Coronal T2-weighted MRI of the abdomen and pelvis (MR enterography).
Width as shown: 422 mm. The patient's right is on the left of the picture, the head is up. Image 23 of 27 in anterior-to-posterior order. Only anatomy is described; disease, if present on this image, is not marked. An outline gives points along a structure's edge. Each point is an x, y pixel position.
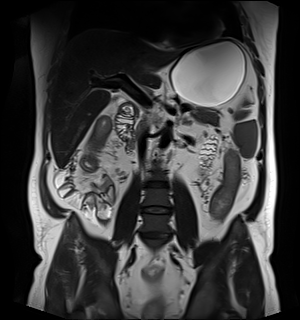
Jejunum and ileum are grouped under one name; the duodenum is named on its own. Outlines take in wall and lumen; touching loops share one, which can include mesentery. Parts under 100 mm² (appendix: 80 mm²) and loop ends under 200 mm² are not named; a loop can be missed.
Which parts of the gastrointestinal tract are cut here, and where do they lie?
This slice shows the stomach to the left of the midline, the duodenum to the right of the midline, the small intestine on both sides of the midline, the ascending colon to the right of the midline, the descending colon to the left of the midline, the sigmoid colon and the rectum.
The stomach lies at outline 221,39 230,39 234,41 245,55 245,77 235,95 226,102 213,107 199,106 177,95 169,80 169,71 173,64 185,51.
The duodenum is seen at outline 120,98 131,101 138,109 138,116 135,120 133,128 134,149 131,155 128,155 125,152 124,143 119,138 114,129 114,118 118,109 118,100.
Small intestine, 3 separate parts: outline 79,150 75,160 73,184 80,191 84,193 89,192 92,182 99,189 103,183 103,180 100,176 104,173 107,173 113,180 116,200 113,204 112,216 110,220 101,227 98,227 96,224 94,224 85,215 82,208 68,203 56,191 52,183 53,175 64,168 74,152; outline 210,135 215,135 218,140 216,155 210,167 202,168 199,163 200,149; outline 243,168 246,169 247,172 250,176 250,182 247,186 244,186 241,184 241,176.
The ascending colon lies at outline 102,115 106,115 111,119 111,129 97,158 99,161 99,167 96,171 89,173 83,170 79,165 79,160 84,154 84,146 88,141 96,120.
Descending colon: outline 229,149 234,150 241,159 240,179 234,201 226,218 221,222 217,222 210,217 208,207 215,189 222,183 222,171 224,167 223,155.
The sigmoid colon occupies outline 155,256 158,256 160,258 166,260 164,275 158,281 147,282 141,276 141,269.
Rectum: outline 159,281 162,282 162,296 166,301 164,306 163,318 141,319 140,312 151,297 151,290 147,284 155,283.